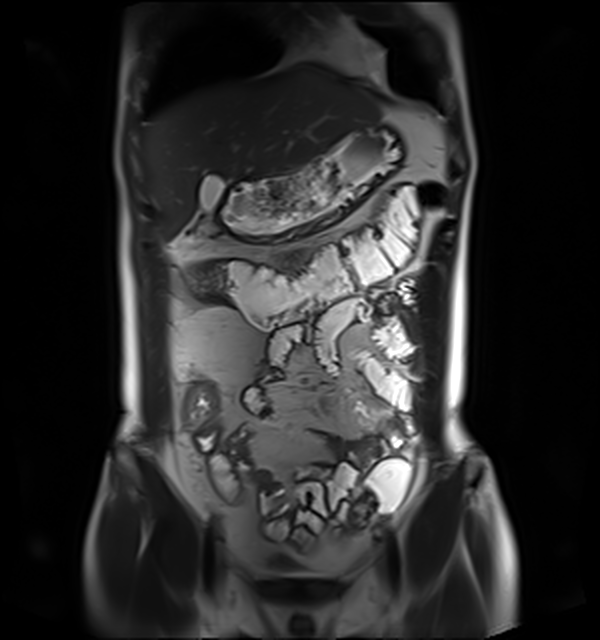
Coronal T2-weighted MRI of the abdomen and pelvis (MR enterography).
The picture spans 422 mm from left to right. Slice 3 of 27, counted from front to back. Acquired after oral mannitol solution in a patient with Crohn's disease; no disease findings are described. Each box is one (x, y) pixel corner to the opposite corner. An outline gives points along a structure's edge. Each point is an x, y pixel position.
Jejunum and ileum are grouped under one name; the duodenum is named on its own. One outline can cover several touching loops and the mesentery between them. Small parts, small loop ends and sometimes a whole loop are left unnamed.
The slice passes through the stomach on both sides of the midline, the small bowel on both sides of the midline, the transverse colon on both sides of the midline and the sigmoid colon to the left of the midline.
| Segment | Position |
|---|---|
| stomach | outline 380,124 397,126 405,144 403,167 378,185 355,211 339,223 291,241 278,239 267,245 258,245 232,237 214,221 214,206 218,198 238,176 289,170 308,156 329,148 346,132 |
| small bowel | outline 362,348 373,352 388,368 417,382 413,412 417,435 363,470 355,499 343,521 337,525 330,523 319,534 311,551 300,553 289,543 272,543 264,539 258,529 260,516 253,483 245,484 245,497 239,505 226,503 214,491 204,456 194,449 190,434 182,429 180,412 186,382 194,378 209,378 217,384 217,417 223,428 223,437 242,422 247,422 253,430 247,447 255,467 269,470 285,486 291,498 296,470 312,462 333,464 336,461 324,438 316,433 318,430 341,436 344,440 357,440 364,433 364,426 352,409 356,400 367,406 372,424 381,424 394,413 393,407 374,395 370,384 354,365 352,352; outline 404,274 415,274 419,284 419,311 405,316 409,339 417,346 413,369 399,361 386,359 370,341 368,328 352,325 339,338 341,373 337,377 328,375 318,365 309,345 298,345 289,354 285,379 265,386 275,415 271,419 258,419 242,407 240,392 256,379 264,365 262,360 268,336 262,332 273,332 324,306 363,294 372,286 385,282 388,288 393,288 396,280; outline 292,250 305,250 309,256 303,271 297,277 288,275 280,267 280,258 |
| transverse colon | outline 422,180 441,182 447,188 447,203 437,211 425,212 413,261 383,283 324,305 273,331 254,329 237,309 229,305 208,305 206,302 210,298 204,295 202,288 197,283 186,283 186,268 208,258 247,258 252,262 265,262 297,278 314,250 326,242 337,242 346,232 370,221 374,204 384,190 398,182 417,184 |
| sigmoid colon | outline 400,448 417,450 417,475 407,499 395,513 387,517 372,515 365,529 340,535 336,526 344,521 352,502 362,493 364,474 376,460 |